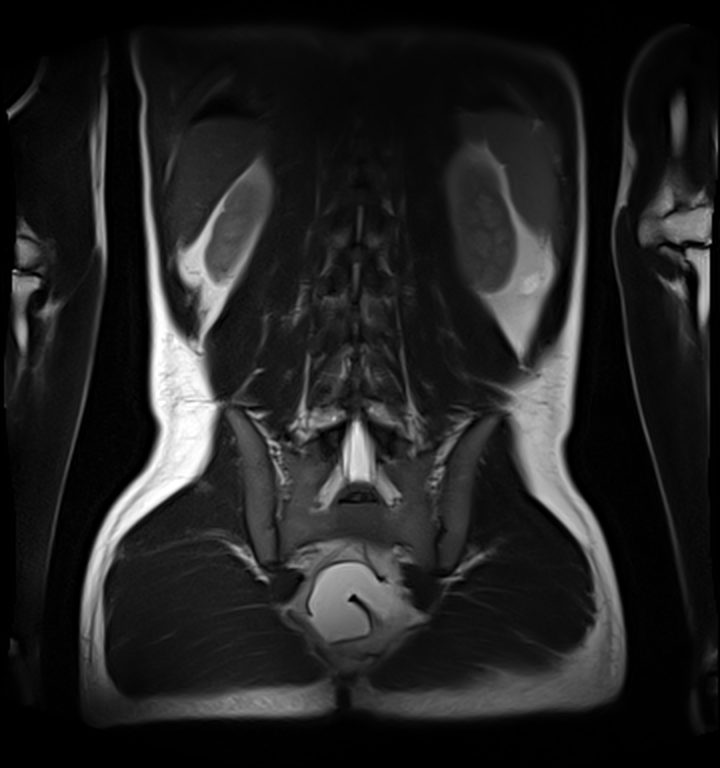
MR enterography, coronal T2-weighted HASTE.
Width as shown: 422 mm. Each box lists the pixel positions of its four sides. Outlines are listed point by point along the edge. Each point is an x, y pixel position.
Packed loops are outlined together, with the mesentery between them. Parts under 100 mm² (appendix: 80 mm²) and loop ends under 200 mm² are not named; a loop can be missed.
Seen on this image: the sigmoid colon and the rectum.
The sigmoid colon is seen at box left=366, top=566, right=403, bottom=621.
The rectum occupies box left=304, top=560, right=375, bottom=647.